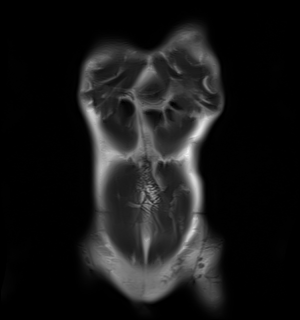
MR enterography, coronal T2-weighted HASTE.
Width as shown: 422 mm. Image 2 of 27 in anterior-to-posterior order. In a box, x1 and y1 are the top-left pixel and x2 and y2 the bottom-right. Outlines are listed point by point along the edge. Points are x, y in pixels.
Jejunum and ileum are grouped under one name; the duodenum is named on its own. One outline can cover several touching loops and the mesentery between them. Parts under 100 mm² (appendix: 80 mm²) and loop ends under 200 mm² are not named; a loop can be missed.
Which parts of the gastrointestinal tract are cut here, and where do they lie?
The stomach occupies box x1=137 y1=78 x2=169 y2=100.
The small bowel is seen at outline 145,166 149,166 150,174 160,190 165,192 170,197 170,200 161,210 149,215 143,211 141,205 137,202 138,179.
The transverse colon appears in 3 parts: box x1=119 y1=99 x2=134 y2=116; box x1=144 y1=109 x2=162 y2=126; box x1=169 y1=99 x2=181 y2=109.
The sigmoid colon is seen at box x1=180 y1=199 x2=189 y2=230.